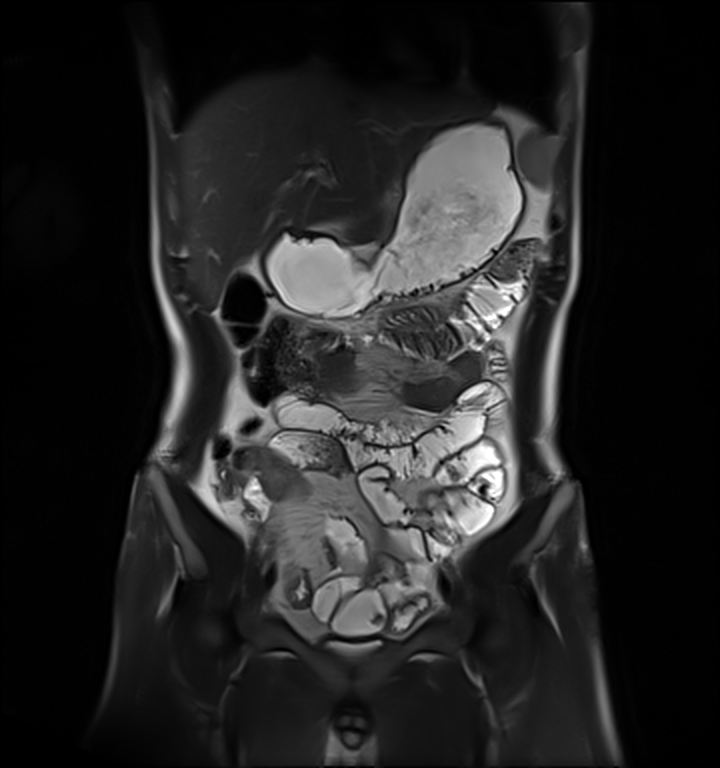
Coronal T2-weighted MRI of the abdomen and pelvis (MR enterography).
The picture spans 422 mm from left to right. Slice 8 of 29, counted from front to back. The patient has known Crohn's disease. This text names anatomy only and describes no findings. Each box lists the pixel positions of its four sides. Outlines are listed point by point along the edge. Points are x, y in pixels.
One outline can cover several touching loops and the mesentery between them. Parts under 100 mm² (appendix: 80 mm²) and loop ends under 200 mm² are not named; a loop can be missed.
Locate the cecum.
Box left=210, top=434, right=241, bottom=499.
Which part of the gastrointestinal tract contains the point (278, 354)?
Transverse colon.
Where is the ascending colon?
Box left=238, top=416, right=263, bottom=435.
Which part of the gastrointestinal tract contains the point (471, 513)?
Sigmoid colon.
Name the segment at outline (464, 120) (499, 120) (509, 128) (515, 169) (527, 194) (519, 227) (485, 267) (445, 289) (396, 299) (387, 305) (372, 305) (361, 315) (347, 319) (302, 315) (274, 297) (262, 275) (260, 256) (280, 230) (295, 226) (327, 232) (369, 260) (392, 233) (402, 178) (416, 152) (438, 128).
Stomach.
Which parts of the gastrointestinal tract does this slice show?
Seen on this image: the stomach on both sides, the small intestine on both sides, the cecum on the right side, the ascending colon on the right side, the transverse colon on both sides and the sigmoid colon on the left side.